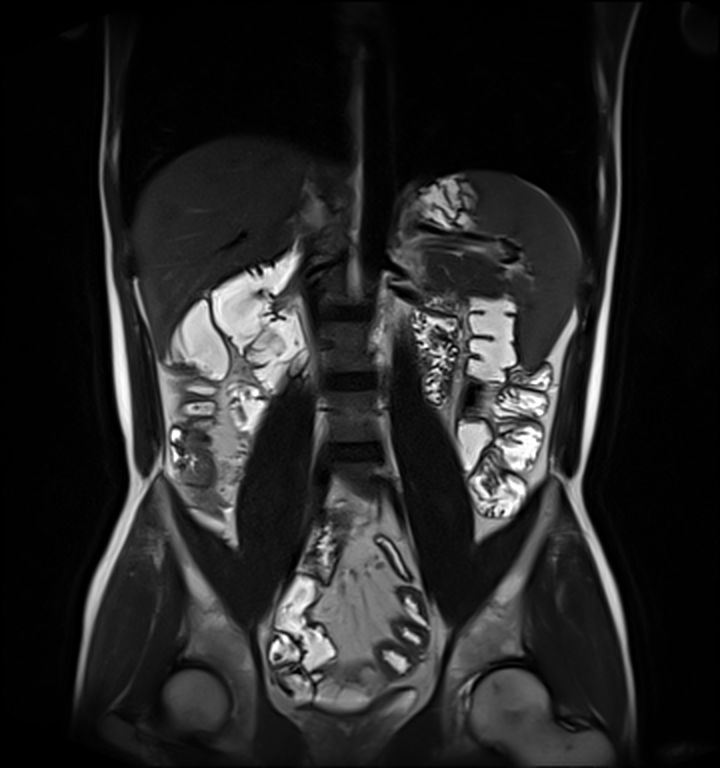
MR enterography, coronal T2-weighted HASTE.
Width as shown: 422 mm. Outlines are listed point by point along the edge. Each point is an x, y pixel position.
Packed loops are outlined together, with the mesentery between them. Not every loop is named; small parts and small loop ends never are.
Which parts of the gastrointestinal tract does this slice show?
This slice shows the stomach on the patient's left, the duodenum on the patient's right, the small intestine on both sides of the midline, the cecum on the patient's right, the ascending colon on the patient's right, the descending colon on the patient's left and the sigmoid colon.
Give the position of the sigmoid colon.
Outline 398,586 415,588 421,594 427,645 413,671 390,679 374,661 372,648 394,635 390,622 404,609 394,593.
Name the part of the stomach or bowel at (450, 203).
Stomach.
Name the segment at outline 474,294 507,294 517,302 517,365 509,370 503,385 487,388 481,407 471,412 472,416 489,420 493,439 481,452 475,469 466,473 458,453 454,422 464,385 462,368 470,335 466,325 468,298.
Descending colon.
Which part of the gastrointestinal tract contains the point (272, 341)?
Duodenum.